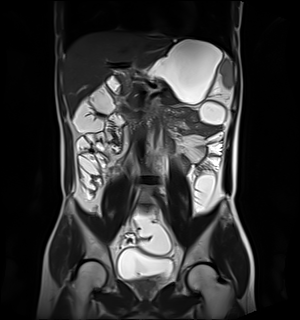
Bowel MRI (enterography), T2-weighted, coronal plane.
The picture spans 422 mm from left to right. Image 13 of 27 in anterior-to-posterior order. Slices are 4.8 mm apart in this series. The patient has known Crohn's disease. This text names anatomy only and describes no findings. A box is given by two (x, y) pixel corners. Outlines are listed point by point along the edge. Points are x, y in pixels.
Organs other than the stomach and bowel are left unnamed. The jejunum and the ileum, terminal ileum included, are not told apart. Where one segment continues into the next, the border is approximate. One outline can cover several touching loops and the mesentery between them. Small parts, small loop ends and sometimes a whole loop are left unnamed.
This slice shows the stomach on both sides of the midline, the duodenum on both sides of the midline, the small bowel on both sides of the midline, the cecum to the right of the midline, the ascending colon to the right of the midline, the transverse colon to the right of the midline, the descending colon to the left of the midline and the sigmoid colon.
Bowel segments:
- Stomach: outline (110, 74) (117, 75) (117, 77) (120, 80) (122, 86) (122, 89) (120, 92) (121, 95) (114, 94) (105, 84) (105, 78); box (146, 37)-(223, 105)
- Duodenum: outline (118, 75) (120, 75) (124, 79) (125, 85) (127, 87) (127, 93) (126, 94) (123, 95) (121, 94) (123, 86) (121, 80) (118, 77); outline (162, 105) (169, 105) (172, 107) (170, 115) (166, 118) (166, 120) (163, 123) (160, 121) (154, 129) (147, 129) (143, 126) (139, 126) (133, 133) (130, 133) (128, 129) (129, 123) (141, 121) (145, 122) (149, 116) (155, 116) (159, 113) (158, 110)
- Small bowel: outline (114, 112) (120, 113) (127, 122) (123, 129) (122, 150) (118, 154) (109, 154) (110, 159) (106, 169) (110, 167) (114, 167) (113, 171) (104, 179) (103, 184) (98, 187) (93, 181) (93, 177) (99, 176) (102, 171) (95, 155) (91, 151) (78, 153) (75, 142) (82, 135) (101, 131) (105, 126) (105, 120); box (120, 231)-(137, 248); outline (176, 106) (185, 106) (196, 110) (199, 120) (202, 123) (222, 126) (224, 132) (223, 150) (220, 166) (216, 172) (210, 168) (204, 169) (193, 181) (191, 181) (186, 176) (179, 155) (183, 153) (194, 164) (197, 164) (207, 152) (207, 147) (204, 144) (205, 142) (203, 138) (197, 134) (179, 135) (168, 127) (166, 129) (168, 134) (173, 139) (174, 150) (169, 152) (163, 146) (161, 131) (164, 128) (164, 123) (167, 120) (167, 118) (171, 115) (173, 107)
- Cecum: box (81, 182)-(97, 200)
- Ascending colon: outline (83, 152) (91, 152) (94, 155) (101, 172) (99, 175) (91, 175) (92, 181) (80, 184) (77, 168) (77, 154); outline (102, 84) (113, 96) (116, 104) (115, 109) (104, 118) (95, 114) (94, 109) (90, 103) (91, 93)
- Transverse colon: outline (90, 94) (89, 103) (93, 109) (94, 114) (104, 119) (104, 126) (97, 132) (79, 133) (72, 124) (72, 119) (80, 102)
- Descending colon: box (194, 169)-(217, 211); box (198, 99)-(227, 124); outline (216, 80) (219, 82) (220, 89) (226, 94) (229, 95) (228, 99) (226, 99) (223, 96) (215, 96) (214, 95) (210, 96) (209, 95) (209, 91) (211, 88) (214, 87) (214, 84)
- Sigmoid colon: box (133, 208)-(172, 257)